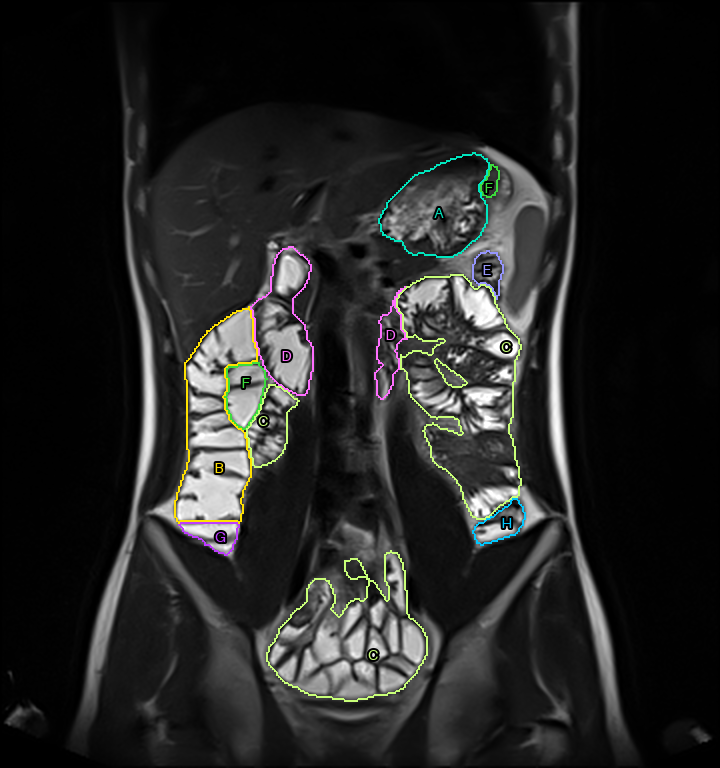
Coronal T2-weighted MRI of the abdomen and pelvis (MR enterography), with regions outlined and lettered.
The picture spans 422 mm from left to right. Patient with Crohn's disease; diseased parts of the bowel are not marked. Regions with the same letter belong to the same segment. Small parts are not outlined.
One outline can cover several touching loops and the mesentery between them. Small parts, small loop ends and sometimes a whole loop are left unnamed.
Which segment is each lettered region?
A: stomach
B: ascending colon
C: small intestine
D: duodenum
E: descending colon
F: transverse colon
G: cecum
H: sigmoid colon